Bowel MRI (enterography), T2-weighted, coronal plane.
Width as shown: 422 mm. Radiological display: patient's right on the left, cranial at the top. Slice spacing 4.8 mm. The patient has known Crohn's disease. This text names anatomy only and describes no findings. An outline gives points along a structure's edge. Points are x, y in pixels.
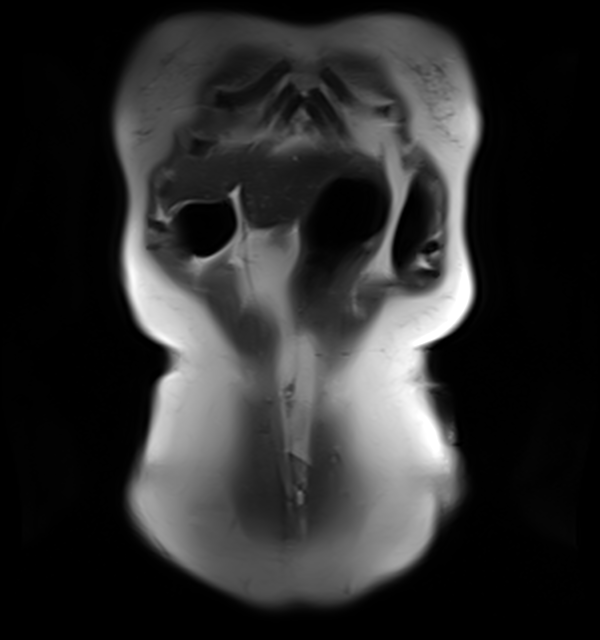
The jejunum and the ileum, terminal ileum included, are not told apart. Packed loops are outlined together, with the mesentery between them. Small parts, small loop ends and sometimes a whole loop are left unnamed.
The stomach lies in 2 separate regions: outline 224,264 233,266 237,272 237,297 241,298 243,307 259,310 263,318 267,331 255,345 238,339 232,331 234,322 218,319 212,309 214,274; outline 362,162 379,168 389,186 391,203 383,235 375,251 353,273 313,299 296,299 292,295 292,272 300,255 302,214 330,180.
Transverse colon, 2 separate parts: outline 220,200 231,202 235,210 237,227 233,237 209,257 180,255 172,245 172,220 176,212 188,202; outline 418,172 425,172 431,178 433,219 427,237 411,258 411,267 403,275 396,275 390,269 394,224 408,193 410,180.